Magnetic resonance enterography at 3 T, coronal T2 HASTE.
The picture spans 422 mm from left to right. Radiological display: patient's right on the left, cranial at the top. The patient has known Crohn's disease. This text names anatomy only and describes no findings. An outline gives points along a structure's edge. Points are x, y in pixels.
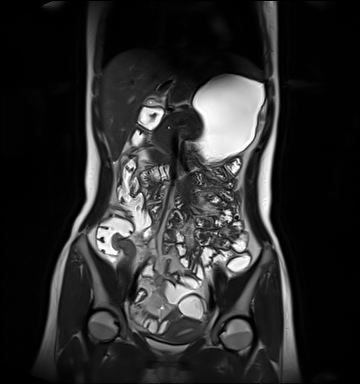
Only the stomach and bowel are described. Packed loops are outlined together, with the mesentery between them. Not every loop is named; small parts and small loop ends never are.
This slice shows the stomach on both sides, the duodenum, the small intestine on both sides, the cecum on the right side, the ascending colon on the right side, the transverse colon on the right side and the sigmoid colon.
The stomach lies in 2 separate regions: outline 136,128 147,134 145,142 149,146 149,152 143,164 145,168 139,167 138,154 134,153 131,150 132,146 130,145 130,137; outline 220,73 237,73 263,81 266,85 266,101 257,117 257,132 251,144 221,165 205,166 198,160 185,141 187,139 194,138 202,128 202,120 192,105 191,94 210,77.
The duodenum appears in 2 parts: outline 140,106 161,106 165,110 166,115 158,129 146,130 135,121 136,112; outline 166,164 169,164 167,181 156,182 149,179 147,173 148,170 158,165.
The small intestine appears in 4 parts: outline 115,234 129,240 133,244 135,247 133,257 126,256 121,248 113,246 112,236; outline 140,288 146,290 147,294 137,302 146,312 158,317 160,322 163,320 173,319 179,314 182,315 179,320 170,325 166,333 155,335 135,322 129,315 130,304; outline 142,170 146,172 149,181 158,183 165,188 164,203 158,210 160,219 156,224 156,230 153,236 147,243 143,242 142,234 145,230 149,228 151,217 148,214 147,204 139,181 139,173; outline 236,156 241,157 242,164 235,178 236,188 233,190 233,199 239,206 239,217 243,221 243,229 248,232 247,247 242,252 234,252 226,262 218,261 214,265 214,268 210,269 208,276 203,280 201,286 192,291 188,296 175,305 170,305 158,293 157,287 152,281 141,276 141,269 148,257 153,257 155,259 154,268 156,272 166,280 174,280 170,276 164,274 165,262 168,259 171,260 168,268 170,273 176,270 184,272 187,268 182,266 175,251 175,246 167,253 163,252 162,247 165,217 174,206 176,190 179,191 182,199 180,210 184,218 184,221 177,226 184,233 185,244 189,250 191,250 195,244 193,237 194,217 205,219 208,215 218,216 220,212 216,205 206,201 203,196 192,193 193,187 197,184 194,181 194,172 202,170 205,172 208,167 222,167.
Cecum: outline 98,226 114,233 111,236 111,244 114,248 120,249 118,257 115,258 114,262 107,260 105,255 97,248 94,243 94,233.
Ascending colon: outline 110,203 113,203 115,205 118,204 132,223 133,231 127,238 98,224 98,222 103,218 105,209 109,206.
Transverse colon: outline 124,153 130,156 137,155 138,167 133,173 133,175 136,176 138,179 140,187 138,190 141,192 144,199 144,206 147,209 148,216 150,217 148,227 142,231 139,235 134,232 134,223 116,200 114,193 119,169 119,159.
The sigmoid colon lies in 2 separate regions: outline 191,293 200,295 206,301 206,314 200,321 186,317 178,310 177,304 188,297; outline 247,250 250,250 252,254 250,264 241,271 230,271 226,267 226,263 229,259.